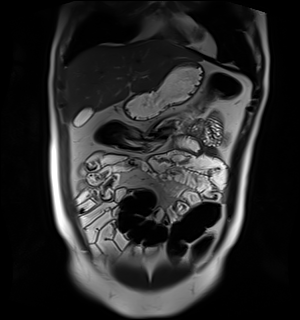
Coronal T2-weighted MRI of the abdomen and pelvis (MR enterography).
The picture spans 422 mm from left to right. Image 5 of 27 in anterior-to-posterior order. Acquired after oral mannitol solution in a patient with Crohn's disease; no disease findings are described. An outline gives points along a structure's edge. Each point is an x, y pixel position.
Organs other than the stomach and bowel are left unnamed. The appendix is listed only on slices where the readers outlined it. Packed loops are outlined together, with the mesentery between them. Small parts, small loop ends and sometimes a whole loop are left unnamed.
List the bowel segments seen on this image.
The slice passes through the stomach on both sides, the small intestine (jejunum and ileum) on both sides, the transverse colon on both sides and the sigmoid colon on both sides.
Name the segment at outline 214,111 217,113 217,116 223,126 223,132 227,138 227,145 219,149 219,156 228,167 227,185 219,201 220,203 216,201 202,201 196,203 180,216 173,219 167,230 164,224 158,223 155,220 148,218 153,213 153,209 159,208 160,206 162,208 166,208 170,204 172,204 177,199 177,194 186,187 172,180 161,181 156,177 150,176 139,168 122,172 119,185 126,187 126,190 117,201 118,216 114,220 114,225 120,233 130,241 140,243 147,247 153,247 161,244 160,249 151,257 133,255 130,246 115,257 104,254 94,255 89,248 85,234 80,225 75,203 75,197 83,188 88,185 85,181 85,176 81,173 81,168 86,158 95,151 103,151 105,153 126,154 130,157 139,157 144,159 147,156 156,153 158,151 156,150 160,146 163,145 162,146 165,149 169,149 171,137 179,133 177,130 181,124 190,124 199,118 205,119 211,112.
Small intestine (jejunum and ileum).
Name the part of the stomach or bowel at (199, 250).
Sigmoid colon.
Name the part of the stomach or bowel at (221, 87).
Transverse colon.
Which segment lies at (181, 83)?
Stomach.